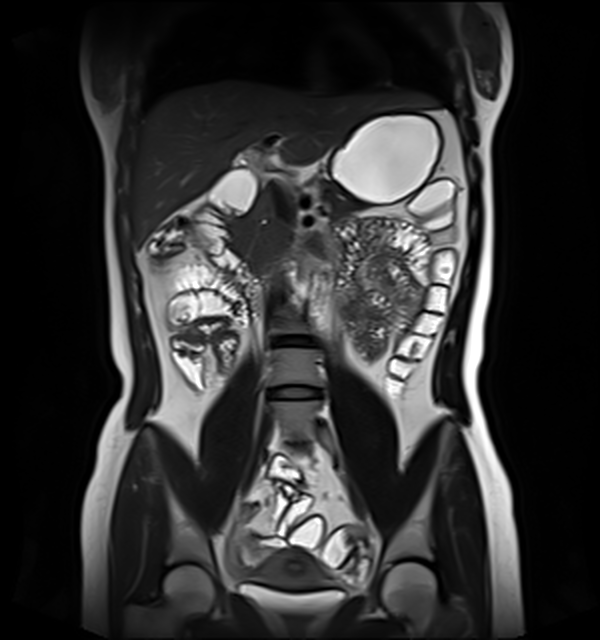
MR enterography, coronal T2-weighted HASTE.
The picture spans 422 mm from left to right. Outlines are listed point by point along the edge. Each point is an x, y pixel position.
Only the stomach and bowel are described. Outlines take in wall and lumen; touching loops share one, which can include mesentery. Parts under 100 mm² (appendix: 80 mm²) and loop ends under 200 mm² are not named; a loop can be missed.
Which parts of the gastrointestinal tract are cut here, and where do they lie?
The slice passes through the stomach on the left side, the duodenum on both sides, the small intestine (jejunum and ileum) on both sides, the ascending colon on the right side, the transverse colon on both sides, the descending colon on the left side and the sigmoid colon.
The stomach is seen at outline 384,112 421,112 431,116 441,128 443,151 431,179 417,193 393,205 368,205 330,179 326,162 332,150 346,139 354,126.
The duodenum lies in 2 separate regions: outline 236,166 247,166 259,178 259,193 249,213 225,220 231,249 247,262 254,274 265,280 255,313 232,280 208,261 192,237 194,208 206,203 208,190 216,178; outline 344,218 351,220 353,231 349,241 343,244 337,259 330,261 328,250 322,243 322,234 328,222 339,222.
Small intestine (jejunum and ileum), 3 separate parts: outline 186,264 207,264 219,270 231,280 253,312 253,319 247,327 233,326 239,334 239,347 225,373 216,369 216,358 209,345 188,337 185,331 172,327 168,321 168,302 176,293 174,282 180,268; outline 268,478 289,484 298,490 305,490 315,501 289,534 289,545 283,549 274,549 259,565 250,567 240,561 238,552 242,542 250,532 271,536 276,527 272,517 274,486; outline 350,216 407,220 419,226 431,244 421,307 405,331 389,336 387,351 373,363 364,361 356,353 340,313 344,294 334,285 340,252 354,231 354,224 348,219.
The ascending colon lies in 2 separate regions: outline 164,224 169,226 169,237 181,251 168,257 161,267 156,267 148,253 148,242 154,232; outline 176,334 199,340 203,348 201,367 205,385 199,391 192,389 184,381 172,363 170,340.
The transverse colon lies in 2 separate regions: outline 176,214 191,216 191,237 183,251 170,237 168,222; outline 442,176 451,178 457,184 455,203 446,203 419,219 410,215 406,211 406,202 428,182.
Descending colon, 2 separate parts: outline 444,246 455,248 457,269 451,282 443,323 439,326 425,359 407,380 405,391 392,397 384,391 386,362 392,355 396,336 412,325 412,320 422,307 424,290 430,283 430,256 434,250; outline 446,204 455,204 457,208 459,235 453,241 432,245 428,241 430,232 420,223 420,218.
The sigmoid colon appears in 2 parts: outline 274,452 287,456 303,472 307,487 294,487 262,475 266,462; outline 304,514 321,514 327,520 328,534 342,524 351,528 357,547 341,569 326,567 320,559 319,549 306,551 290,545 288,538 296,531.